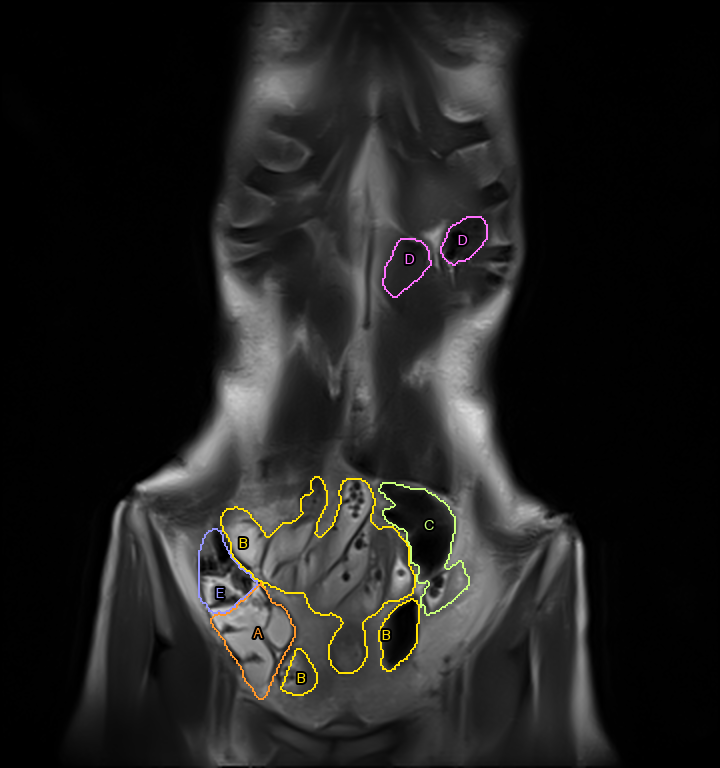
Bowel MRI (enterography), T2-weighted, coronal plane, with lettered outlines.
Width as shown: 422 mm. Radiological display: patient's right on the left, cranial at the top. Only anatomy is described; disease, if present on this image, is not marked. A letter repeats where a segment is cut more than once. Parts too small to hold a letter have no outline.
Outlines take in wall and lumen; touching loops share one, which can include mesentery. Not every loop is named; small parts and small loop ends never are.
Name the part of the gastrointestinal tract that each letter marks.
A: cecum
B: small intestine (jejunum and ileum)
C: sigmoid colon
D: stomach
E: ascending colon